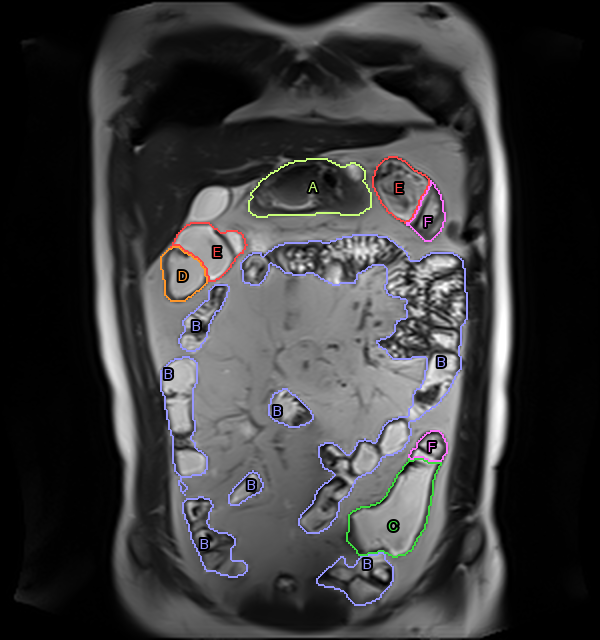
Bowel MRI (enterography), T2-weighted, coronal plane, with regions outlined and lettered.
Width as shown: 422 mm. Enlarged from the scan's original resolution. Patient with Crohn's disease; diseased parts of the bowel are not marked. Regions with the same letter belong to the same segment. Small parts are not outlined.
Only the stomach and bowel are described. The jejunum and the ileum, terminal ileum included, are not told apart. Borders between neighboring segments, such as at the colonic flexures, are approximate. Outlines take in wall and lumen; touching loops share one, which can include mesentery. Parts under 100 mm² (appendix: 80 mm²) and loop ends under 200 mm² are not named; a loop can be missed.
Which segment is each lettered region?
A: stomach
B: small intestine
C: sigmoid colon
D: ascending colon
E: transverse colon
F: descending colon